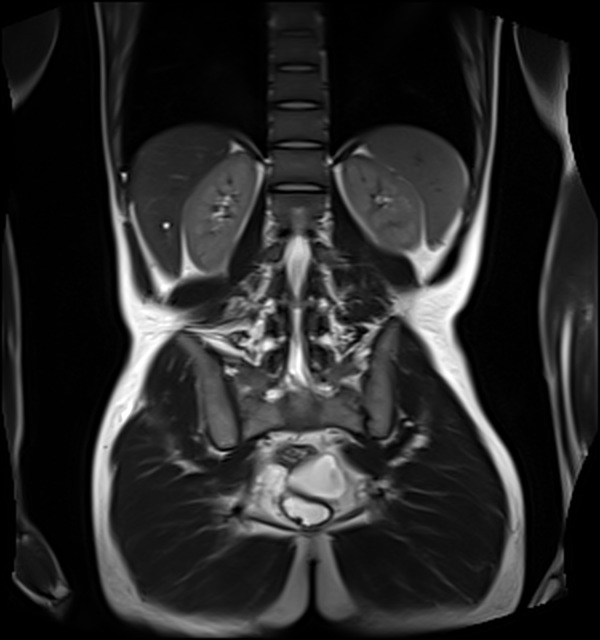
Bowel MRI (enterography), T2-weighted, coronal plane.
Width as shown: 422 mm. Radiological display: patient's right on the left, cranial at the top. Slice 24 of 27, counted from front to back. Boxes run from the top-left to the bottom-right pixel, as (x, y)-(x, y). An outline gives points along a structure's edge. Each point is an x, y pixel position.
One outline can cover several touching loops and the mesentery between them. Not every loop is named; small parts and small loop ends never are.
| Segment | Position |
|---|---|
| sigmoid colon | box (260, 440)-(347, 501) |
| rectum | box (278, 490)-(333, 527) |